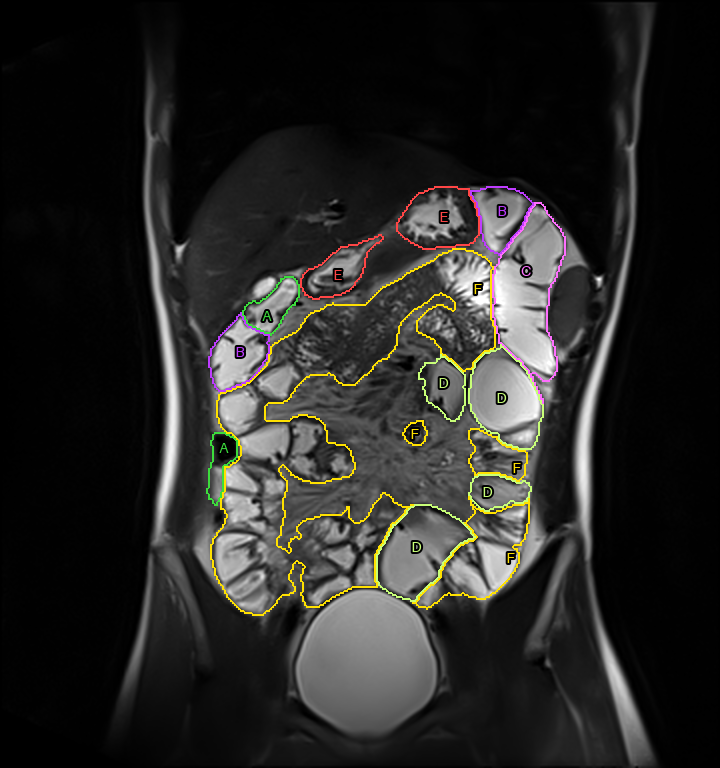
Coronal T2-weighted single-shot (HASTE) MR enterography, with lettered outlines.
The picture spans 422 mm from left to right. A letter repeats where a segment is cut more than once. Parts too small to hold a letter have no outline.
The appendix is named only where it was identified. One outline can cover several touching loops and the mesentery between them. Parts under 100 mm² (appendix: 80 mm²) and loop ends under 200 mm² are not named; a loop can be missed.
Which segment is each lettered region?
A: ascending colon
B: transverse colon
C: descending colon
D: sigmoid colon
E: stomach
F: small intestine